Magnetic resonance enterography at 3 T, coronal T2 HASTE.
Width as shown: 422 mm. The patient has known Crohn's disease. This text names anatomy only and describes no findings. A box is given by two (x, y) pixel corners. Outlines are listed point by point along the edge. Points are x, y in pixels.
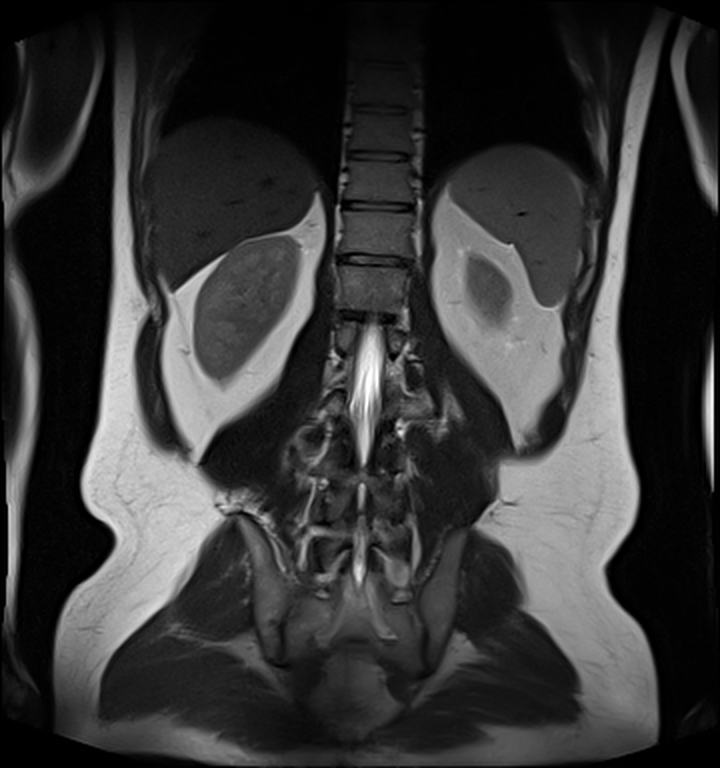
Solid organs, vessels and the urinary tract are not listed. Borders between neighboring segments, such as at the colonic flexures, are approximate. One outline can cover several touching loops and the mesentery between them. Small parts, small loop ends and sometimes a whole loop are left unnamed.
This image shows no part of the stomach, small intestine, colon or rectum.